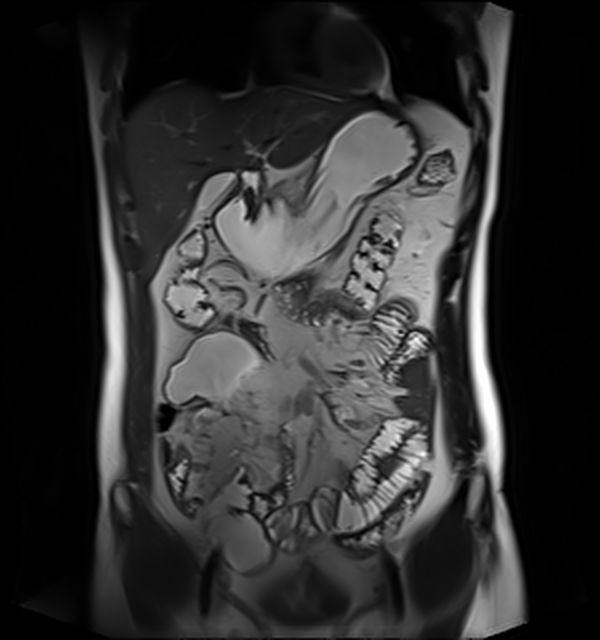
Coronal T2-weighted MRI of the abdomen and pelvis (MR enterography).
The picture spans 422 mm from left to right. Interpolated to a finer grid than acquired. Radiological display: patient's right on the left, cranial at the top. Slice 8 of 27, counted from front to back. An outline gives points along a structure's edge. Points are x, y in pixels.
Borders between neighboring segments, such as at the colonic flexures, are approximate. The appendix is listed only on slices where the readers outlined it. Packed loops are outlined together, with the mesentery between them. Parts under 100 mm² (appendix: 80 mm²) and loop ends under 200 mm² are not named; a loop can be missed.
{"stomach": "outline 370,108 397,112 415,124 421,136 423,153 411,173 365,204 337,255 320,259 313,267 285,279 262,279 248,273 218,241 210,223 212,212 239,184 262,198 279,196 289,204 294,214 301,214 306,207 306,190 316,158 326,140 348,116", "duodenum": "outline 242,168 261,168 265,172 265,191 261,195 252,193 238,183 238,172", "small intestine": "outline 206,332 231,332 245,338 257,348 257,359 231,399 223,404 229,415 212,421 201,431 188,431 186,414 166,401 162,384 192,340; outline 302,274 313,276 312,298 326,290 335,290 348,300 359,302 362,310 377,308 376,304 379,306 400,296 415,302 419,310 415,325 427,328 433,336 429,354 429,375 435,386 431,453 415,470 413,481 399,492 379,519 361,527 336,529 333,535 326,533 315,541 304,543 297,553 276,549 273,561 267,567 255,573 238,573 226,565 220,550 204,535 204,524 218,511 218,506 206,503 190,519 182,515 170,499 164,474 180,448 185,446 189,450 193,462 187,478 186,496 209,496 242,464 253,470 253,489 267,492 280,481 282,466 276,440 282,424 287,424 295,474 287,501 293,504 307,500 318,486 325,484 337,488 340,472 354,467 378,429 380,418 400,413 392,398 403,394 404,390 384,383 378,366 372,361 367,319 342,319 323,327 310,327 288,319 278,307 272,286 280,280; outline 334,408 363,422 363,427 361,429 344,429 336,425 332,419", "cecum": "outline 160,438 167,438 172,446 178,444 183,446 173,454 171,465 165,473 162,471 160,463 160,450 158,449", "ascending colon": "outline 158,402 163,402 179,412 163,433 156,429", "transverse colon": "outline 194,226 203,226 207,236 207,257 197,281 207,290 215,317 205,327 186,329 170,309 166,288 178,269 176,246; outline 246,318 253,320 256,324 263,324 259,330 259,335 265,342 265,347 273,361 264,359 260,350 242,333 240,324; outline 392,208 399,208 403,218 401,245 385,270 385,281 379,288 375,307 362,309 358,298 346,289 350,256 356,251 360,238 368,233 370,220 378,212; outline 446,148 451,150 455,160 453,181 425,197 408,195 406,188 414,181 426,158", "sigmoid colon": "outline 422,470 431,474 431,483 411,521 397,537 380,543 368,551 367,555 348,553 334,543 332,536 336,530 361,528 379,520 396,501 400,492 414,483"}